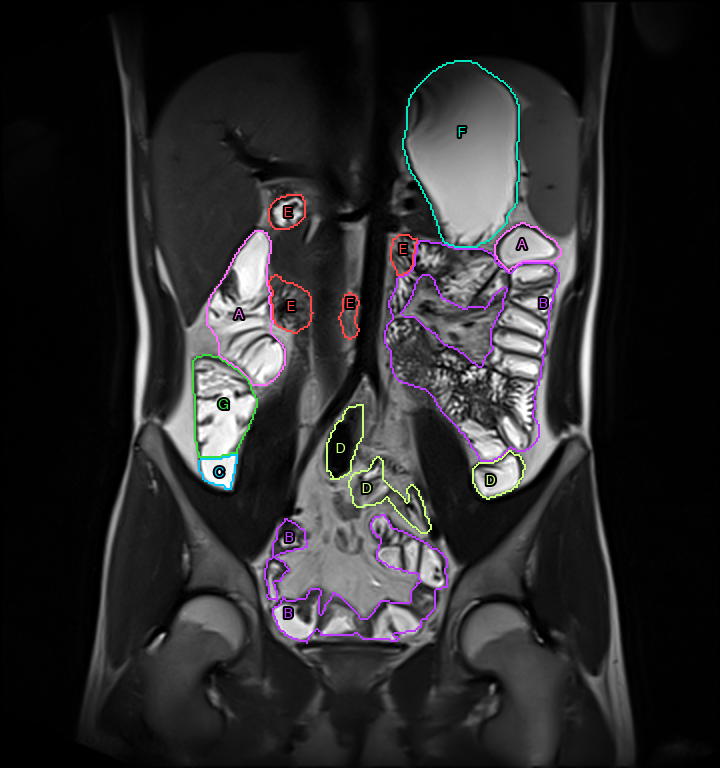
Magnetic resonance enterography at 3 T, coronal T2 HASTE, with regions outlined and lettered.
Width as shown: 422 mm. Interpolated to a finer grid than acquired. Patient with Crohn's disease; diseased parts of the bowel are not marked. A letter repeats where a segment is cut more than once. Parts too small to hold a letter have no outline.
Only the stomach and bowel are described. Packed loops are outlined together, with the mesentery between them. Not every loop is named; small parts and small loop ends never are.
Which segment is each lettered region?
A: transverse colon
B: small intestine
C: cecum
D: sigmoid colon
E: duodenum
F: stomach
G: ascending colon